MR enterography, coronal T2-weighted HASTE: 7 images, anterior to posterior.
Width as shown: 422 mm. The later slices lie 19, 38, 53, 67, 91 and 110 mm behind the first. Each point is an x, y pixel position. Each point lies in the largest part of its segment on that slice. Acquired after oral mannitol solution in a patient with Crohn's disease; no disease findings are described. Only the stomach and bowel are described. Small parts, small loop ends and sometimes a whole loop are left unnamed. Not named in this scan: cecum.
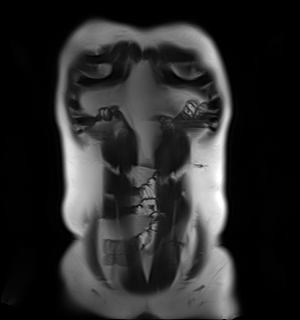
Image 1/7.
Jejunum/ileum (143, 237).
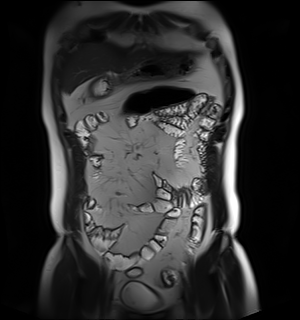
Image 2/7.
Stomach (172, 65), jejunum/ileum (194, 201), transverse colon (142, 102), descending colon (199, 217), sigmoid colon (197, 233).
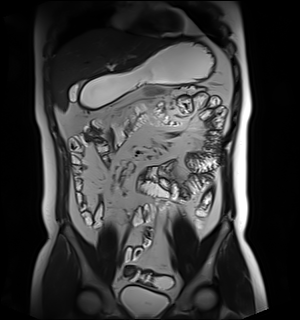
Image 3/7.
Stomach (186, 62), jejunum/ileum (209, 163), ascending colon (117, 136), transverse colon (191, 90), descending colon (204, 208), sigmoid colon (147, 277).
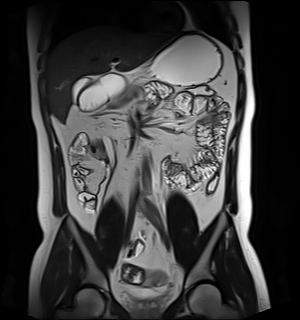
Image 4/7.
Stomach (193, 59), duodenum (154, 100), jejunum/ileum (182, 180), ascending colon (104, 149), transverse colon (204, 90), descending colon (212, 184), sigmoid colon (133, 275).
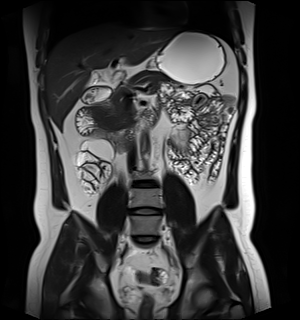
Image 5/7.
Stomach (192, 58), duodenum (85, 124), jejunum/ileum (188, 114), ascending colon (101, 148), transverse colon (210, 90), descending colon (230, 107), sigmoid colon (158, 276), rectum (147, 306).
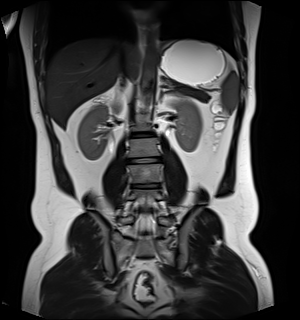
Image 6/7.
Stomach (196, 63), duodenum (100, 99), descending colon (220, 115), rectum (143, 292).
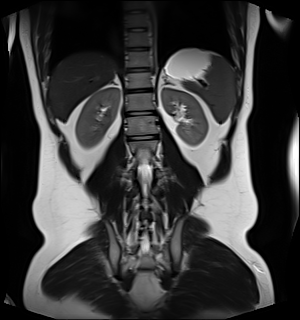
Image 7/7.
Stomach (188, 63).
Summary: stomach (images 2, 3, 4, 5, 6 and 7); duodenum (images 4, 5 and 6); jejunum/ileum (images 1, 2, 3, 4 and 5); ascending colon (images 3, 4 and 5); transverse colon (images 2, 3, 4 and 5); descending colon (images 2, 3, 4, 5 and 6); sigmoid colon (images 2, 3, 4 and 5); rectum (images 5 and 6).